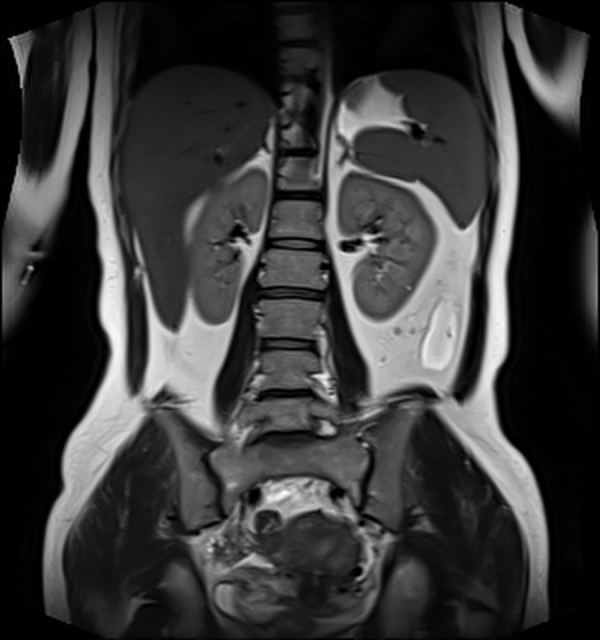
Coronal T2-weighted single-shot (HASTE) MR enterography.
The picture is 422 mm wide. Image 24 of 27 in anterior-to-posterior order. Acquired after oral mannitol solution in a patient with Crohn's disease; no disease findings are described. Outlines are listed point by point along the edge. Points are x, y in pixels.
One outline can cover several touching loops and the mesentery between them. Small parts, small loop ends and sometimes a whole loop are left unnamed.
Stomach: outline (368, 76) (377, 76) (388, 90) (403, 94) (403, 109) (411, 125) (407, 131) (366, 127) (351, 141) (346, 141) (336, 131) (338, 102) (345, 98) (353, 104) (364, 91) (360, 82).
The small bowel lies in 3 separate regions: outline (230, 522) (257, 538) (265, 555) (262, 557) (256, 551) (235, 565) (218, 563) (214, 559) (212, 544) (228, 543) (222, 534); outline (216, 580) (243, 582) (235, 592) (235, 603) (247, 618) (247, 625) (230, 619) (214, 605) (212, 586); outline (266, 482) (285, 482) (293, 488) (293, 493) (281, 501) (266, 501) (262, 495) (262, 486).
Descending colon: outline (442, 298) (453, 300) (459, 308) (459, 335) (451, 363) (443, 371) (428, 371) (420, 363) (420, 340) (434, 306).
Sigmoid colon: outline (262, 510) (277, 512) (281, 520) (267, 535) (260, 535) (252, 529) (254, 514).